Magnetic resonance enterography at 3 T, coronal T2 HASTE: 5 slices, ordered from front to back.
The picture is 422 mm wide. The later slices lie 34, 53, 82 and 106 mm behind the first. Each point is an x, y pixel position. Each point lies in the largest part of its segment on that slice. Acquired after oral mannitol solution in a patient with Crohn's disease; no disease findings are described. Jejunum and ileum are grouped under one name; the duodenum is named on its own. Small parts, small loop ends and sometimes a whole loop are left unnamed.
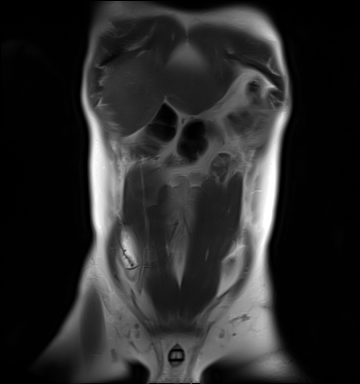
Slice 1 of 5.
Small intestine (128, 252), transverse colon (193, 143).
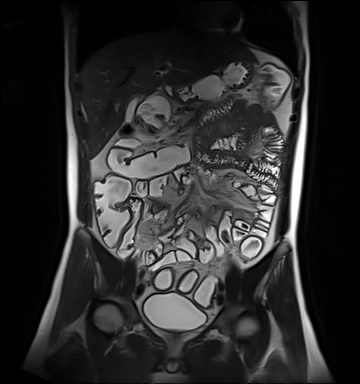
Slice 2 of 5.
Stomach (237, 74), small intestine (271, 199), cecum (111, 225), ascending colon (109, 192), transverse colon (152, 114), descending colon (272, 93), sigmoid colon (203, 295).
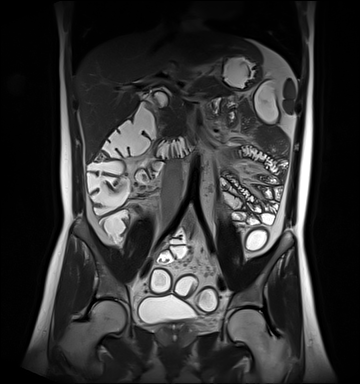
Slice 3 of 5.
Stomach (240, 71), duodenum (165, 149), small intestine (266, 219), cecum (114, 226), ascending colon (108, 187), transverse colon (144, 116), descending colon (265, 99), sigmoid colon (160, 282).
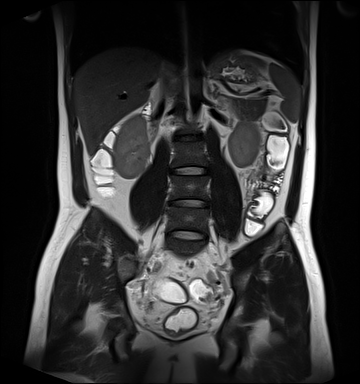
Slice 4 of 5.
Stomach (233, 70), duodenum (147, 111), small intestine (252, 182), ascending colon (104, 174), descending colon (277, 145), sigmoid colon (168, 290), rectum (183, 319).
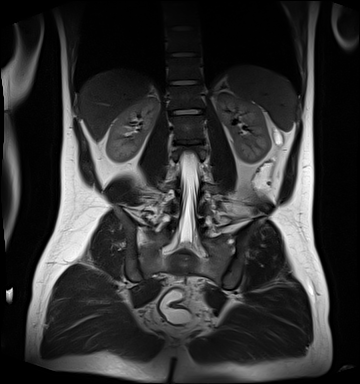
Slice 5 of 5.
Descending colon (261, 181), rectum (169, 307).
Summary: stomach (slices 2, 3 and 4); duodenum (slices 3 and 4); small intestine (slices 1, 2, 3 and 4); cecum (slices 2 and 3); ascending colon (slices 2, 3 and 4); transverse colon (slices 1, 2 and 3); descending colon (slices 2, 3, 4 and 5); sigmoid colon (slices 2, 3 and 4); rectum (slices 4 and 5).